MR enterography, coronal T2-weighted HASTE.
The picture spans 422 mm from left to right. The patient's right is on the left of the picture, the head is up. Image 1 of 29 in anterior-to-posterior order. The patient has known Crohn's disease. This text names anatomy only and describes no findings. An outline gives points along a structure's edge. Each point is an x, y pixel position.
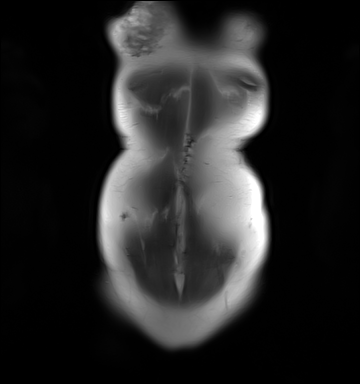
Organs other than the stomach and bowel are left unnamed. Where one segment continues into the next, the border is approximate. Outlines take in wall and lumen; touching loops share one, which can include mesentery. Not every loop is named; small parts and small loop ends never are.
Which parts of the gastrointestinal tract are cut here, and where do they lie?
This image shows no part of the stomach, small intestine, colon or rectum.